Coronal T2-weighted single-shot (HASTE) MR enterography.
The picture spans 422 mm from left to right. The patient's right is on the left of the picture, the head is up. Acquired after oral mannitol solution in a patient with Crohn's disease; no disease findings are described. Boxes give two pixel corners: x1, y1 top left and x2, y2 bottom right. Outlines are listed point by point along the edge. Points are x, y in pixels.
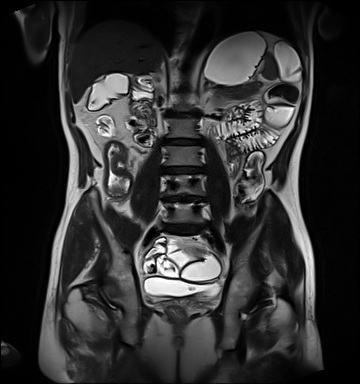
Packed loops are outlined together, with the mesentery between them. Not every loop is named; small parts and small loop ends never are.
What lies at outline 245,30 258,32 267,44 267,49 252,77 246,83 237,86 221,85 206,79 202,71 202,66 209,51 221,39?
Stomach.
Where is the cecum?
Box x1=103 y1=163 x2=131 y2=200.
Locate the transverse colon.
Outline 91,87 98,90 101,93 117,97 119,99 114,100 109,105 100,110 89,111 85,105.
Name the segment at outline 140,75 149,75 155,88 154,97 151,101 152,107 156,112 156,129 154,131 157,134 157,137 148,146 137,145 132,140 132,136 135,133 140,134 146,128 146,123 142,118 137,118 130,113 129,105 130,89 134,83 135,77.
Duodenum.
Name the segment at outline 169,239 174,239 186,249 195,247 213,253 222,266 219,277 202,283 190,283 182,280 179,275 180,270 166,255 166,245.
Sigmoid colon.
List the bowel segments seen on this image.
The slice passes through the stomach on the patient's left, the duodenum on the patient's right, the small intestine on both sides of the midline, the cecum on the patient's right, the ascending colon on the patient's right, the transverse colon on the patient's right, the descending colon on the patient's left, the sigmoid colon and the rectum.